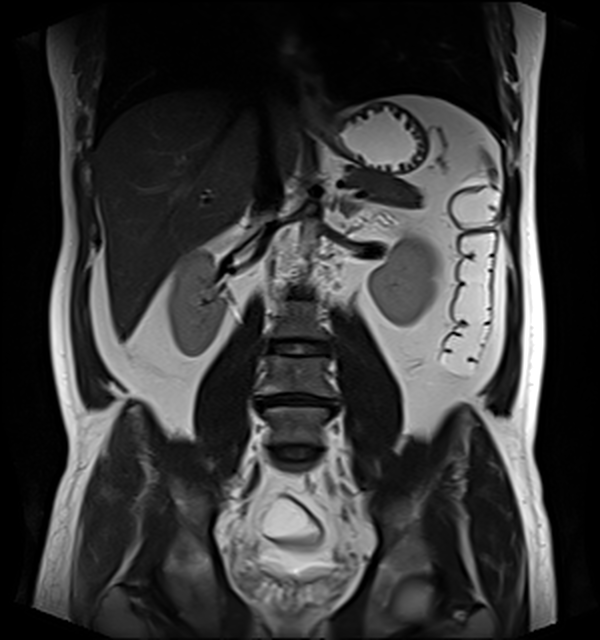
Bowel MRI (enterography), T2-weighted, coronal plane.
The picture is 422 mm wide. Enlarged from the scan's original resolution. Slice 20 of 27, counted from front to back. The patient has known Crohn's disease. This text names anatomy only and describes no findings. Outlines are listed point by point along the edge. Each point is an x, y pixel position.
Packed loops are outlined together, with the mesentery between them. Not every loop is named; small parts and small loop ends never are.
Seen on this image: the stomach on the patient's left, the small intestine (jejunum and ileum) on the patient's left, the descending colon on the patient's left and the rectum.
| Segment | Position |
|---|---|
| stomach | outline (376, 102) (393, 102) (409, 110) (425, 128) (429, 153) (417, 169) (395, 175) (378, 173) (336, 155) (328, 147) (326, 138) (344, 118) |
| small intestine (jejunum and ileum) | outline (364, 210) (371, 212) (372, 216) (376, 212) (389, 212) (397, 223) (385, 229) (371, 223) (364, 225) (358, 219) (360, 212) |
| descending colon | outline (476, 170) (485, 170) (501, 188) (501, 207) (495, 226) (499, 237) (493, 266) (493, 319) (475, 371) (469, 377) (454, 377) (438, 363) (440, 342) (454, 327) (448, 308) (456, 289) (454, 268) (460, 259) (456, 249) (460, 230) (448, 213) (448, 200) (460, 187) (460, 182) |
| rectum | outline (280, 492) (297, 496) (323, 522) (325, 541) (317, 551) (282, 549) (262, 537) (258, 516) (266, 502) |